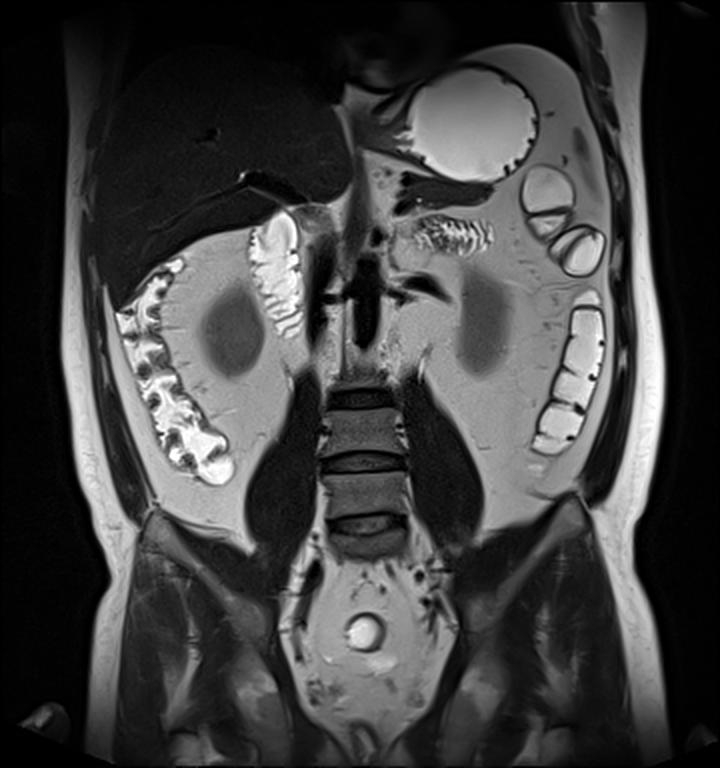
Coronal T2-weighted single-shot (HASTE) MR enterography.
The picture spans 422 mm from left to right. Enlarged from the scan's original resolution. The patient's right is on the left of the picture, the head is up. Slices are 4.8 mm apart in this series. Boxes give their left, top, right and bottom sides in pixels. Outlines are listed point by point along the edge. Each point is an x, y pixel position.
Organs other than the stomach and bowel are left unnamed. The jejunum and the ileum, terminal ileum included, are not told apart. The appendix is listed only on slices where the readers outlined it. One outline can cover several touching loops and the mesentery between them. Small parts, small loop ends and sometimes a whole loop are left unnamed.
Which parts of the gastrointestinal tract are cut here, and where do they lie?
This slice shows the stomach, the duodenum on the right side, the small intestine on the left side, the cecum on the right side, the ascending colon on the right side, the descending colon on the left side, the sigmoid colon and the rectum.
The stomach occupies box left=392, top=60, right=539, bottom=183.
The duodenum occupies box left=244, top=208, right=303, bottom=339.
The small intestine lies at box left=410, top=214, right=493, bottom=255.
Cecum: outline (226, 458) (233, 460) (235, 464) (235, 473) (227, 483) (223, 485) (208, 485) (200, 479) (199, 475) (194, 475) (198, 472) (207, 472) (210, 468) (221, 464).
Ascending colon: outline (174, 256) (183, 256) (185, 267) (175, 276) (165, 296) (161, 335) (185, 389) (203, 408) (211, 425) (227, 436) (231, 456) (197, 473) (174, 471) (158, 447) (148, 410) (136, 391) (134, 374) (126, 367) (124, 352) (118, 347) (120, 338) (114, 325) (114, 312) (132, 299) (156, 268).
The descending colon lies in 2 separate regions: outline (538, 164) (559, 168) (573, 180) (573, 221) (587, 222) (607, 238) (601, 265) (591, 277) (568, 277) (524, 223) (518, 203) (520, 180); outline (586, 286) (599, 290) (607, 322) (607, 353) (597, 391) (575, 443) (552, 459) (541, 477) (534, 477) (528, 473) (530, 438) (560, 361) (572, 298).
The sigmoid colon lies at outline (358, 612) (375, 612) (385, 622) (387, 631) (381, 649) (399, 658) (399, 663) (387, 675) (376, 675) (368, 663) (370, 654) (354, 651) (344, 641) (344, 626).
Rectum: box left=348, top=720, right=381, bottom=767.